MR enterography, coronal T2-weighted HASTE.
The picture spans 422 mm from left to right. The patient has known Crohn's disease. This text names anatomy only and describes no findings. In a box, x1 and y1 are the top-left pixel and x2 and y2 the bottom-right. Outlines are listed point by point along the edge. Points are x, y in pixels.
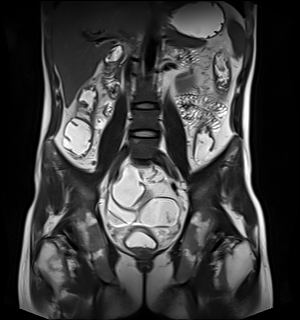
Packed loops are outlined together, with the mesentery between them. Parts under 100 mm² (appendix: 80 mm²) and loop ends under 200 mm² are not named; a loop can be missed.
{"stomach": "box x1=167 y1=1 x2=225 y2=39", "duodenum": "box x1=102 y1=44 x2=124 y2=101", "jejunum/ileum": "outline 106,106 112,107 111,114 106,118 105,123 101,128 95,128 94,126 97,120 99,118 104,117 103,110; outline 108,190 110,191 110,196 116,207 128,212 134,212 136,214 136,218 124,227 113,227 107,222 106,208 109,196; box x1=167 y1=47 x2=199 y2=66; box x1=175 y1=89 x2=227 y2=132", "ascending colon": "box x1=62 y1=85 x2=98 y2=159", "descending colon": "box x1=192 y1=124 x2=214 y2=164; box x1=213 y1=49 x2=231 y2=95", "sigmoid colon": "outline 127,164 133,164 136,170 142,175 145,191 143,193 143,199 140,201 141,205 144,201 152,197 169,197 177,202 180,213 175,224 171,226 144,227 137,222 137,207 132,210 126,210 116,206 111,195 111,188 114,183 120,179 121,172", "rectum": "box x1=124 y1=225 x2=158 y2=254"}